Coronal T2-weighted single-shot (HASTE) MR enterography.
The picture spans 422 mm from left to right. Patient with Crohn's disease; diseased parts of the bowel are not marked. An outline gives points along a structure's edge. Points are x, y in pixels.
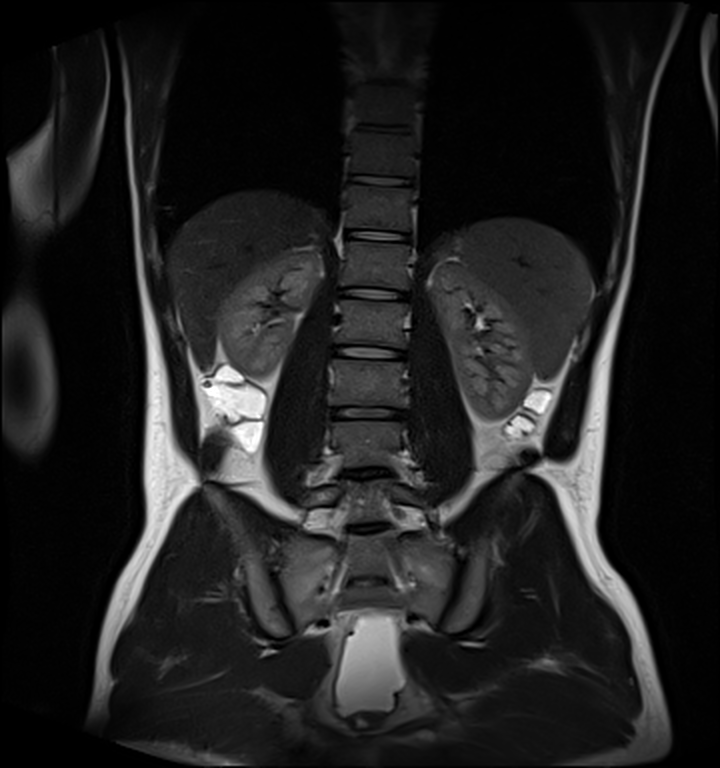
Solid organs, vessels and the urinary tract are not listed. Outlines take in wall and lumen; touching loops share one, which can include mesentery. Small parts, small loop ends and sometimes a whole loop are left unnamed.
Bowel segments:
- Ascending colon: outline (222, 362) (259, 384) (269, 398) (261, 445) (247, 459) (240, 457) (200, 391) (202, 378)
- Descending colon: outline (538, 386) (553, 392) (549, 409) (529, 437) (506, 445) (500, 437) (502, 424) (520, 407) (526, 392)
- Rectum: outline (356, 620) (379, 622) (399, 630) (407, 670) (407, 685) (397, 709) (379, 729) (369, 733) (352, 731) (332, 713) (332, 680) (342, 638)